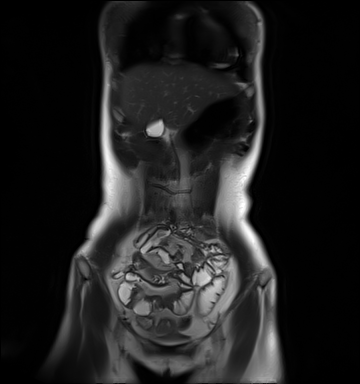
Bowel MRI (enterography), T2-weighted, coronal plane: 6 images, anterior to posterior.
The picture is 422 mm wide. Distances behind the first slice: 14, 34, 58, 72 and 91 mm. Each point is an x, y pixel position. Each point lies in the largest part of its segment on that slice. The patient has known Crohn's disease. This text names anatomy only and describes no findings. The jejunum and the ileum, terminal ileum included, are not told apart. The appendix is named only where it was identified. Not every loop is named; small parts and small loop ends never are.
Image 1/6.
Stomach (216, 116), small intestine (207, 277), appendix (119, 274), sigmoid colon (208, 295).
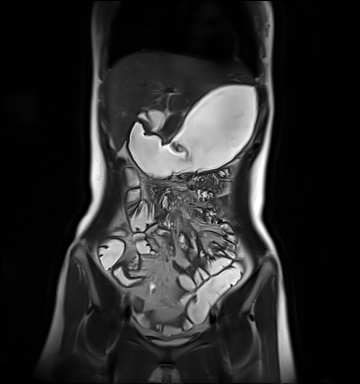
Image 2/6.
Stomach (220, 124), small intestine (226, 262), cecum (110, 250), ascending colon (120, 232), transverse colon (140, 214), sigmoid colon (198, 309).
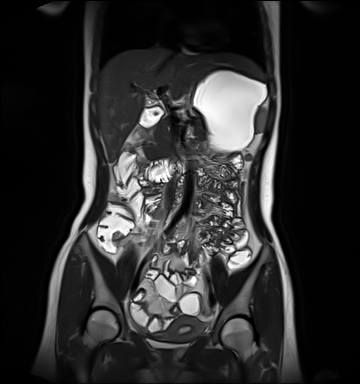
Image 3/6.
Stomach (228, 101), duodenum (161, 171), small intestine (193, 280), cecum (105, 242), ascending colon (115, 215), transverse colon (126, 171), sigmoid colon (190, 304).
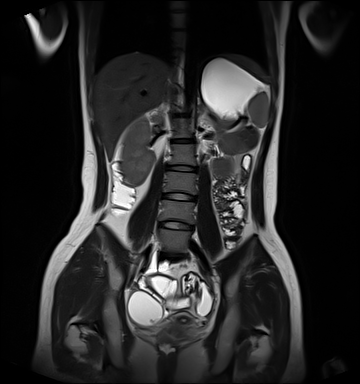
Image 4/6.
Stomach (227, 89), small intestine (238, 211), ascending colon (121, 196), descending colon (246, 162), sigmoid colon (176, 294), rectum (166, 347).
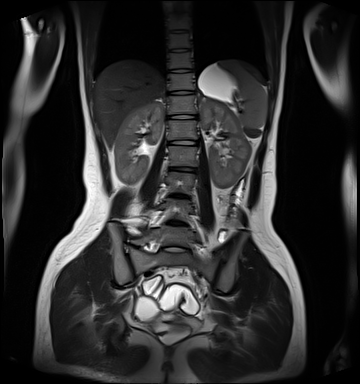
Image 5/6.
Stomach (214, 81), descending colon (236, 194), sigmoid colon (168, 298), rectum (168, 334).
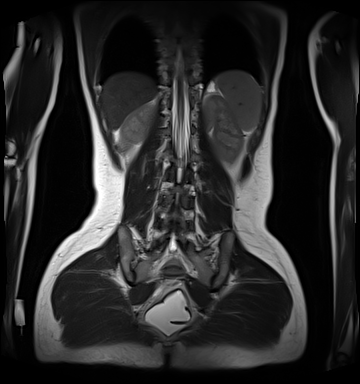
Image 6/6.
Rectum (172, 313).
In order along the tract: stomach (images 1, 2, 3, 4 and 5); duodenum (image 3); small intestine (images 1, 2, 3 and 4); appendix (image 1); cecum (images 2 and 3); ascending colon (images 2, 3 and 4); transverse colon (images 2 and 3); descending colon (images 4 and 5); sigmoid colon (images 1, 2, 3, 4 and 5); rectum (images 4, 5 and 6).